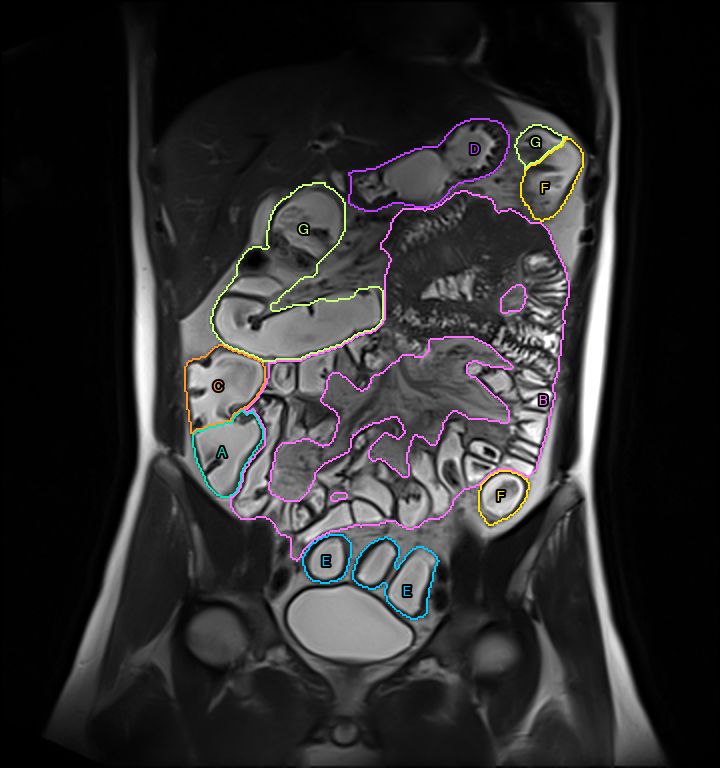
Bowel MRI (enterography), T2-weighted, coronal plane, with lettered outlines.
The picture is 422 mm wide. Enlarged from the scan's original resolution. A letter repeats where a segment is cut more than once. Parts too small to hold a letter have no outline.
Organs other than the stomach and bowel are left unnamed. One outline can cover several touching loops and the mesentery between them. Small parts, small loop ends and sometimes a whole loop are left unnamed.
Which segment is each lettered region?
A: cecum
B: small bowel
C: ascending colon
D: stomach
E: sigmoid colon
F: descending colon
G: transverse colon